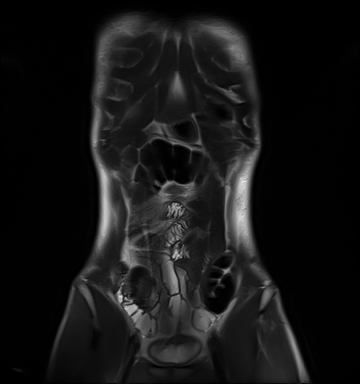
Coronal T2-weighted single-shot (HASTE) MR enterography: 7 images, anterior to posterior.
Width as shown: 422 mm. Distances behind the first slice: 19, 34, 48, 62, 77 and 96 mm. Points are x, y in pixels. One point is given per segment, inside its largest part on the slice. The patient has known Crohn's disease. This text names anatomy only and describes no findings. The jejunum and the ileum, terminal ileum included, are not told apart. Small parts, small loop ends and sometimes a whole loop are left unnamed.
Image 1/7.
Stomach (185, 129), small intestine (129, 308), appendix (127, 301), cecum (118, 281), transverse colon (160, 161), sigmoid colon (217, 293).
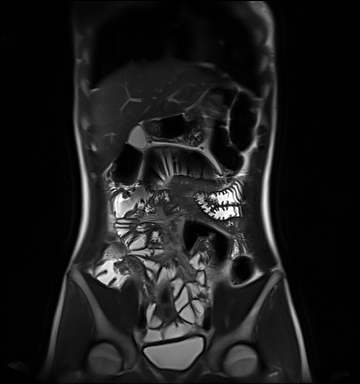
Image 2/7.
Stomach (191, 127), small intestine (230, 211), cecum (109, 273), ascending colon (115, 252), transverse colon (128, 191), descending colon (243, 118), sigmoid colon (193, 229).
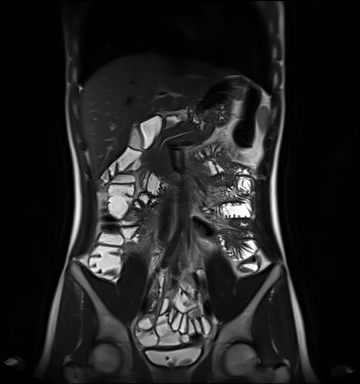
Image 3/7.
Stomach (214, 111), duodenum (151, 183), small intestine (244, 211), cecum (108, 269), ascending colon (108, 244), transverse colon (120, 195), descending colon (244, 132), sigmoid colon (252, 265).
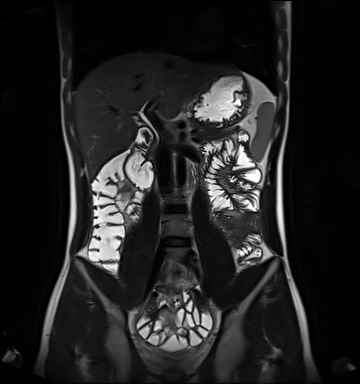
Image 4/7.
Stomach (225, 103), duodenum (140, 172), small intestine (255, 177), cecum (111, 265), ascending colon (108, 231), transverse colon (124, 198), descending colon (243, 137), sigmoid colon (253, 258), rectum (171, 374).
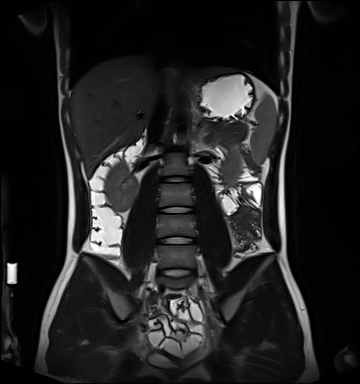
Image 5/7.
Stomach (230, 97), duodenum (133, 152), small intestine (257, 193), ascending colon (107, 230), descending colon (247, 154), sigmoid colon (164, 301), rectum (158, 359).
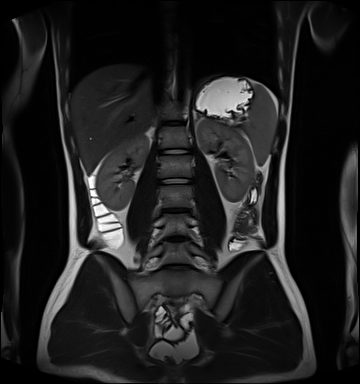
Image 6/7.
Stomach (224, 97), small intestine (161, 310), ascending colon (110, 230), descending colon (235, 243), sigmoid colon (172, 308), rectum (173, 354).
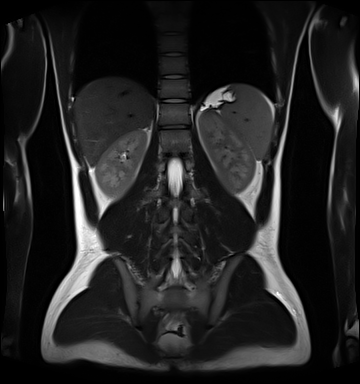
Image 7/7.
Stomach (216, 98), sigmoid colon (170, 323), rectum (172, 342).
In order along the tract: stomach (images 1, 2, 3, 4, 5, 6 and 7); duodenum (images 3, 4 and 5); small intestine (images 1, 2, 3, 4, 5 and 6); appendix (image 1); cecum (images 1, 2, 3 and 4); ascending colon (images 2, 3, 4, 5 and 6); transverse colon (images 1, 2, 3 and 4); descending colon (images 2, 3, 4, 5 and 6); sigmoid colon (images 1, 2, 3, 4, 5, 6 and 7); rectum (images 4, 5, 6 and 7).